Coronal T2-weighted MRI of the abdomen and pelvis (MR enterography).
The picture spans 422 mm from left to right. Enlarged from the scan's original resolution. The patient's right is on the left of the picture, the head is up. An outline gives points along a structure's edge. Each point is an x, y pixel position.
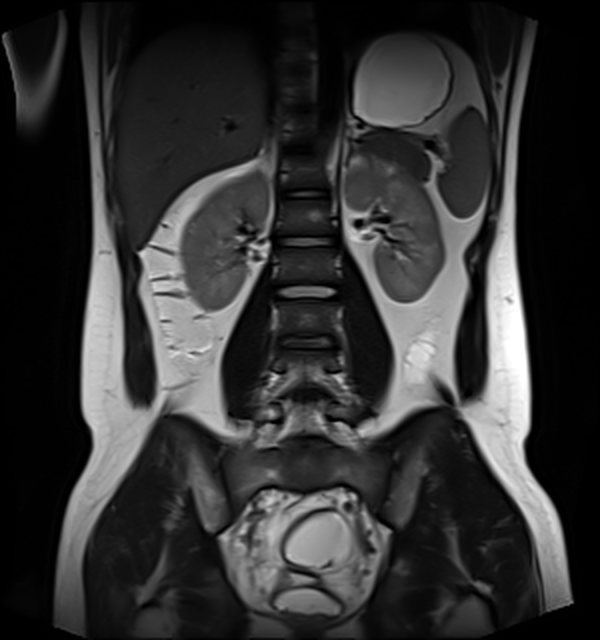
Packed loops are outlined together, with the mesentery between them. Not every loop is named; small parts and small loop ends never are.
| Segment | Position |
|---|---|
| stomach | outline 384,30 419,30 433,36 443,44 455,68 455,87 447,107 411,131 364,127 348,109 348,82 358,54 372,34 |
| jejunum/ileum | outline 420,332 431,334 435,355 429,360 427,371 421,377 404,381 400,371 400,358 |
| ascending colon | outline 182,194 195,194 199,199 195,202 193,217 179,236 179,261 191,293 209,310 209,317 217,328 217,339 215,347 203,359 180,357 174,361 162,355 158,347 148,276 138,265 134,252 150,239 160,212 |
| rectum | outline 316,508 337,508 357,542 357,559 353,565 317,574 321,587 333,592 343,602 343,613 327,621 310,621 270,607 270,594 286,583 288,573 288,562 280,557 280,532 284,526 |